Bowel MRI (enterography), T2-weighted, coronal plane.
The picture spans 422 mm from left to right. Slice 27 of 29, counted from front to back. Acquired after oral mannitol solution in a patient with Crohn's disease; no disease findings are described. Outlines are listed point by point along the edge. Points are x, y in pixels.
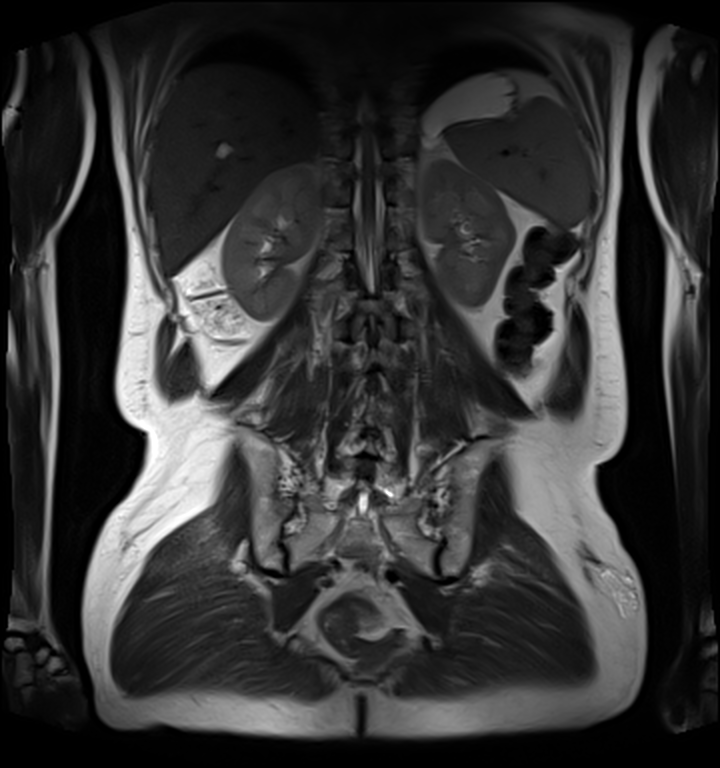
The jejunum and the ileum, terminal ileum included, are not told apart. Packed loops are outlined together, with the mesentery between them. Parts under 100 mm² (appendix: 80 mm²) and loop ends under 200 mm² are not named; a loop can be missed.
Stomach: outline (480, 72) (505, 72) (513, 78) (517, 95) (511, 111) (499, 119) (452, 125) (443, 132) (435, 149) (424, 149) (418, 127) (422, 110) (452, 84).
Ascending colon: outline (202, 264) (215, 266) (219, 281) (253, 320) (255, 331) (247, 341) (226, 343) (210, 337) (182, 303) (182, 284) (186, 274).
Descending colon: outline (534, 226) (569, 230) (577, 238) (577, 247) (561, 265) (551, 264) (553, 279) (537, 290) (537, 299) (549, 308) (553, 325) (549, 335) (531, 348) (533, 367) (527, 373) (510, 373) (494, 361) (494, 334) (504, 320) (512, 319) (504, 311) (506, 272) (512, 266) (526, 265) (522, 244).
The rectum is seen at outline (348, 590) (369, 598) (385, 618) (381, 629) (358, 629) (356, 638) (381, 640) (388, 630) (399, 630) (405, 636) (391, 657) (365, 673) (356, 667) (359, 657) (344, 657) (338, 653) (316, 627) (316, 612) (326, 602).